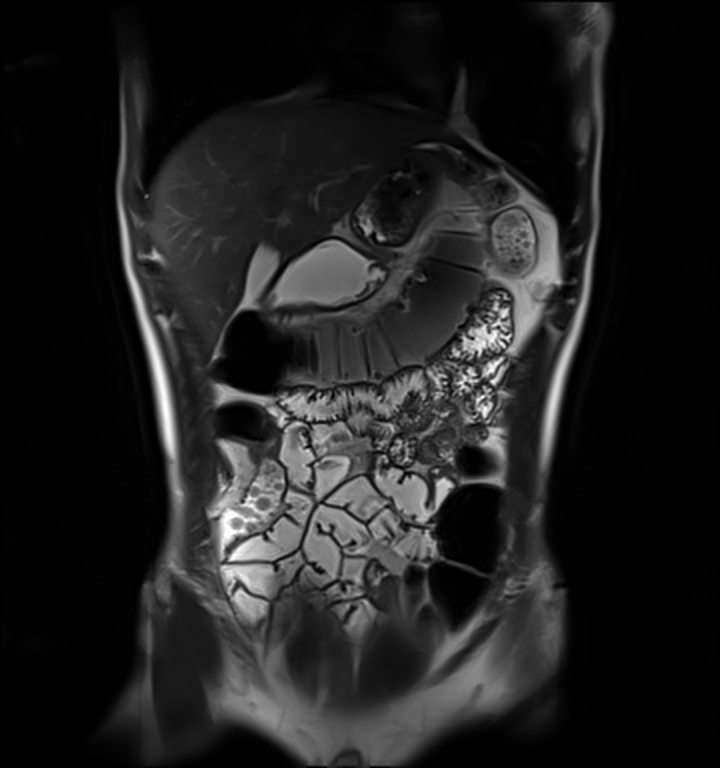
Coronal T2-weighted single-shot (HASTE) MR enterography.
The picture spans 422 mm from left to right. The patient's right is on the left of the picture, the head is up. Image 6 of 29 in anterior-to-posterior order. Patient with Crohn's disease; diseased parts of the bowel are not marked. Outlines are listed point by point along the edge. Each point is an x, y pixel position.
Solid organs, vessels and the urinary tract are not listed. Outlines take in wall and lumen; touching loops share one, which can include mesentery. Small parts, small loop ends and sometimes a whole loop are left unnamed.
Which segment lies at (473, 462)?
Descending colon.
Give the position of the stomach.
Outline 438,144 459,154 461,161 453,177 439,182 433,207 415,235 401,247 377,252 389,268 389,277 369,299 339,311 282,315 262,309 262,290 276,268 292,254 326,236 341,236 361,246 350,231 348,216 366,188 410,150.
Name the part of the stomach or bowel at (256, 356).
Transverse colon.
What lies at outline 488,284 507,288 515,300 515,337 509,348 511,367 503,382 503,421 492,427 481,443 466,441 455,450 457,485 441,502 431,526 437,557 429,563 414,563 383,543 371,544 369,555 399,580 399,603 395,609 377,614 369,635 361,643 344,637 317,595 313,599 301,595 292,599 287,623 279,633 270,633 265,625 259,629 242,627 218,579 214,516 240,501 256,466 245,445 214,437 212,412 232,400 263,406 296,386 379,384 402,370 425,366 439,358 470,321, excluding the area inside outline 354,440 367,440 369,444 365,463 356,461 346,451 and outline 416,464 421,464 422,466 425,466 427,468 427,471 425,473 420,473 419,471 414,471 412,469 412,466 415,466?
Small bowel.
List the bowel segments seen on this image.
This slice shows the stomach on both sides of the midline, the small bowel on both sides of the midline, the transverse colon on both sides of the midline and the descending colon to the left of the midline.